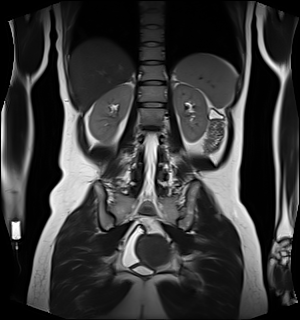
Coronal T2-weighted MRI of the abdomen and pelvis (MR enterography).
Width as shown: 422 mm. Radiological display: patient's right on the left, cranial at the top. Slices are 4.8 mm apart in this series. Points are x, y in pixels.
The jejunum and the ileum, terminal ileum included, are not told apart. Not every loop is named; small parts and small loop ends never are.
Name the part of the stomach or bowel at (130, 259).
Rectum.
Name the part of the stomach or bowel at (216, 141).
Small intestine.
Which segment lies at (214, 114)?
Descending colon.
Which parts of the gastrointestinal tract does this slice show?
Seen on this image: the small intestine on the left side, the descending colon on the left side and the rectum.